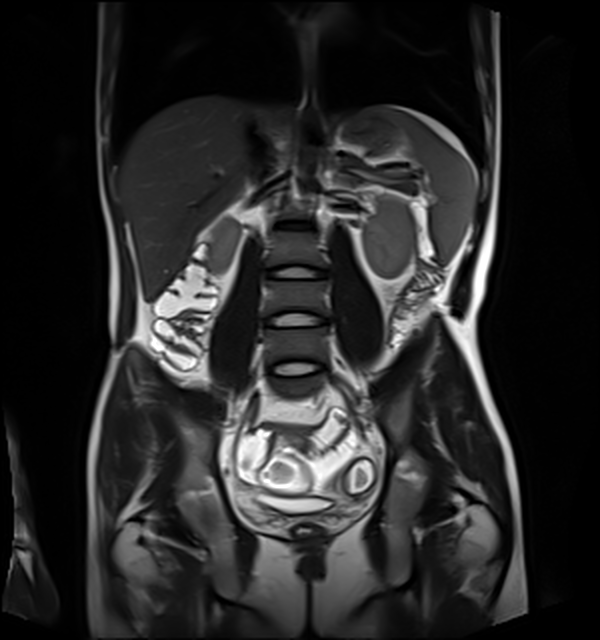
Bowel MRI (enterography), T2-weighted, coronal plane.
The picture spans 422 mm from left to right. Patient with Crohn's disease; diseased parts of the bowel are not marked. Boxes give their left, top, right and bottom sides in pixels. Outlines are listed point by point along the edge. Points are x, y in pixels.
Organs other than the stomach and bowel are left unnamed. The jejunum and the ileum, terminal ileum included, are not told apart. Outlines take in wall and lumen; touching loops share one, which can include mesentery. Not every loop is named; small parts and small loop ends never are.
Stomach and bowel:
- Stomach: box left=338, top=112, right=399, bottom=159
- Jejunum/ileum: outline (332, 406) (339, 406) (347, 412) (347, 421) (357, 434) (355, 457) (348, 459) (335, 477) (316, 477) (308, 458) (281, 437) (273, 438) (275, 453) (259, 471) (248, 475) (238, 467) (236, 446) (248, 430) (266, 420) (284, 424) (319, 424)
- Ascending colon: outline (202, 240) (207, 242) (205, 265) (219, 288) (219, 301) (207, 321) (182, 321) (179, 324) (203, 348) (197, 365) (182, 371) (170, 367) (162, 354) (150, 347) (154, 321) (152, 304) (166, 284) (188, 263) (194, 248)
- Descending colon: outline (422, 196) (427, 200) (429, 233) (437, 250) (437, 261) (445, 270) (447, 281) (435, 295) (413, 300) (417, 309) (409, 318) (409, 331) (392, 347) (388, 343) (388, 316) (402, 288) (416, 273) (416, 226) (410, 213) (410, 202)
- Sigmoid colon: box left=260, top=452, right=315, bottom=497; box left=340, top=456, right=377, bottom=497
- Rectum: box left=288, top=522, right=325, bottom=543